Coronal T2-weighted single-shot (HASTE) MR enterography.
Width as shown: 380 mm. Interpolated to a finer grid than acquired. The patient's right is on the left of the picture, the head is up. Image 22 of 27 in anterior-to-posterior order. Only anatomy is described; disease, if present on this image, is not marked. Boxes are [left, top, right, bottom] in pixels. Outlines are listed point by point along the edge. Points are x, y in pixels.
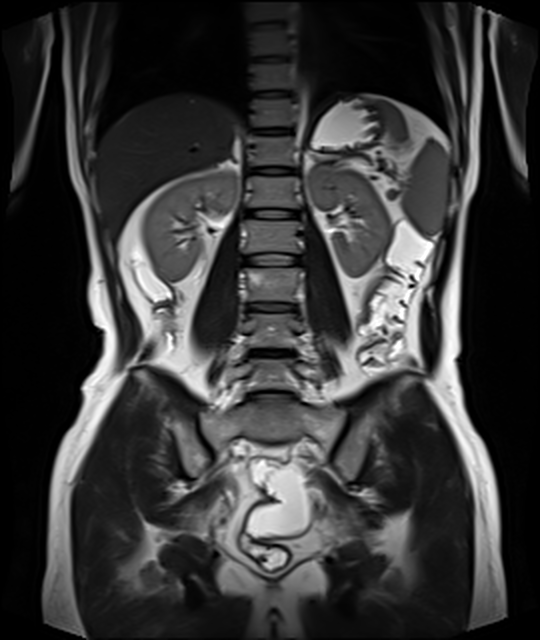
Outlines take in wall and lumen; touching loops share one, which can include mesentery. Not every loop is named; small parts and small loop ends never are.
Seen on this image: the stomach on the left side, the appendix on the right side, the cecum on the right side, the ascending colon on the right side, the descending colon on the left side, the sigmoid colon and the rectum.
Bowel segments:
- Stomach: box [308, 96, 383, 153]
- Appendix: outline 154,306 159,306 160,308 171,308 175,312 175,319 172,319 172,316 167,311 165,313 152,313 152,308
- Cecum: box [162, 320, 179, 353]
- Ascending colon: outline 136,244 147,250 155,273 173,286 177,305 154,305 138,289 130,269 130,252
- Descending colon: outline 400,218 409,220 422,236 431,238 435,247 409,302 403,353 381,373 364,373 356,361 356,350 364,343 356,333 356,320 366,290 382,275 382,256 390,243 394,224
- Sigmoid colon: box [246, 456, 307, 495]
- Rectum: box [236, 486, 313, 573]